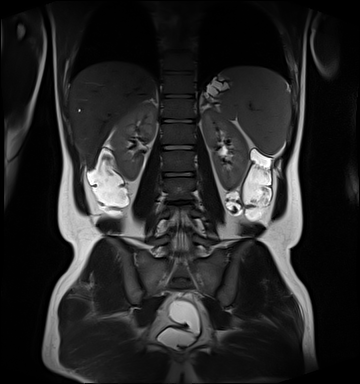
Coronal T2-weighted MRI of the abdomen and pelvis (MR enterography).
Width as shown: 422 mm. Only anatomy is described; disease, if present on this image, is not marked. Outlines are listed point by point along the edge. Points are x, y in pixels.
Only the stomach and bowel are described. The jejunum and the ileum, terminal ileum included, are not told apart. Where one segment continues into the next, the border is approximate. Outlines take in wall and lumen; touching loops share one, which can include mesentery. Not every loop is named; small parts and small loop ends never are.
Seen on this image: the stomach on the patient's left, the small intestine on the patient's left, the ascending colon on the patient's right, the descending colon on the patient's left and the rectum.
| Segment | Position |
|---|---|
| stomach | outline (220, 73) (227, 77) (230, 83) (229, 89) (222, 92) (215, 98) (205, 97) (204, 91) (206, 85) (215, 75) |
| small intestine | outline (229, 191) (237, 191) (238, 193) (238, 203) (242, 209) (239, 215) (234, 215) (226, 207) (225, 195) |
| ascending colon | outline (106, 145) (109, 147) (114, 156) (115, 168) (126, 184) (130, 199) (129, 204) (122, 210) (123, 215) (120, 218) (111, 217) (101, 210) (86, 178) (86, 171) (95, 165) (99, 152) |
| descending colon | outline (252, 148) (272, 158) (272, 198) (261, 217) (253, 221) (245, 217) (244, 208) (240, 200) (240, 188) (251, 162) (249, 152) |
| rectum | outline (178, 298) (189, 300) (196, 305) (202, 323) (202, 332) (197, 341) (180, 351) (167, 348) (155, 339) (159, 331) (174, 323) (167, 315) (167, 307) (170, 302) |